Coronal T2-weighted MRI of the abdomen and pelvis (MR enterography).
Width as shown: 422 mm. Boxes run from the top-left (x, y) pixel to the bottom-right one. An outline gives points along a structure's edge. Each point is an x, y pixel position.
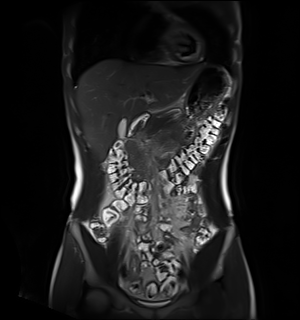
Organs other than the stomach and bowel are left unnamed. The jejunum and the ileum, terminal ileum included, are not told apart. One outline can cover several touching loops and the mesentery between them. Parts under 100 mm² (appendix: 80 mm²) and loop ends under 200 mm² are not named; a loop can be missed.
This slice shows the stomach, the duodenum, the small intestine (jejunum and ileum) on both sides of the midline, the ascending colon on the patient's right, the transverse colon on both sides of the midline and the sigmoid colon.
The stomach occupies outline 208,66 213,66 223,71 228,83 224,95 214,110 201,120 198,119 197,115 190,117 189,114 182,112 179,117 175,119 171,117 150,119 152,114 160,111 175,107 180,109 182,103 187,100 187,92 196,80 199,73.
Duodenum: outline 143,111 149,111 150,118 145,123 141,130 138,131 132,137 127,137 126,132 130,122.
The small intestine (jejunum and ileum) lies in 6 separate regions: outline 115,198 122,198 126,201 128,206 132,207 135,206 136,204 148,203 149,212 146,228 150,230 154,241 163,238 164,233 158,227 159,218 161,216 169,217 172,225 172,232 174,236 172,239 172,251 174,256 167,256 161,259 158,264 154,265 152,268 147,267 142,269 138,276 142,280 142,285 137,293 133,293 127,288 132,250 137,255 138,260 141,260 141,253 135,241 137,236 135,230 138,228 135,224 134,211 132,210 127,216 125,216 122,212 119,219 107,228 101,219 101,212 103,208 107,206; outline 127,139 130,140 136,147 141,149 142,154 145,159 144,174 139,180 133,179 132,175 135,170 132,168 131,161 128,159 123,149 124,142; box (143, 281) to (159, 297); outline 166,151 169,152 170,154 170,157 167,162 161,166 156,165 151,159 152,156 155,155 160,158; box (163, 120) to (196, 144); outline 192,174 196,175 199,179 197,196 201,200 200,207 204,216 196,231 191,230 189,233 185,234 181,230 182,227 186,226 186,221 183,217 186,207 181,204 183,197 174,197 170,195 182,183 185,178.
The ascending colon occupies box (89, 216) to (106, 237).
The transverse colon lies in 2 separate regions: outline 120,138 125,139 122,149 129,161 131,168 134,170 131,175 132,179 135,181 149,180 152,183 151,189 146,191 146,193 150,195 149,200 146,203 136,203 133,206 128,205 127,201 122,197 115,197 110,187 108,177 105,174 108,158 106,153 112,146 113,141; outline 224,98 227,98 227,113 224,121 220,126 218,136 212,144 209,151 197,164 193,172 185,177 172,193 163,193 162,183 159,175 160,169 164,168 171,156 178,152 183,144 190,140 191,136 197,129 196,124 207,116 211,115.
The sigmoid colon appears in 2 parts: box (153, 257) to (180, 296); outline 204,218 206,218 208,221 208,229 210,231 210,236 209,239 195,253 193,252 193,249 195,247 194,239 197,233 197,230 202,225.